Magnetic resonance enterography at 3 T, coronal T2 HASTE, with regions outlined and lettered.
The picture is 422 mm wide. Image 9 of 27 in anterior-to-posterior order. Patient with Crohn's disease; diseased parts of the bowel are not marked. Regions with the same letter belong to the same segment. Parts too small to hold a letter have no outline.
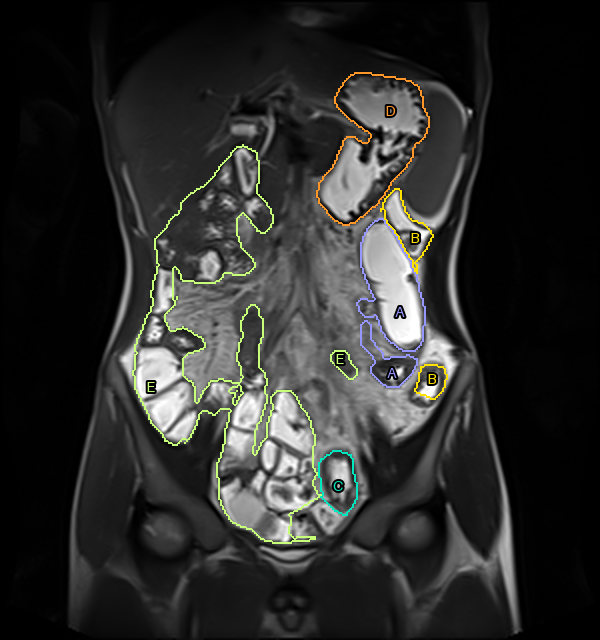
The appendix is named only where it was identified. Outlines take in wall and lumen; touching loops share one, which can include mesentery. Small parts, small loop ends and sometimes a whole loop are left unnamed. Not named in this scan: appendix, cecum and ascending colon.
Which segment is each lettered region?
A: transverse colon
B: descending colon
C: sigmoid colon
D: stomach
E: small bowel